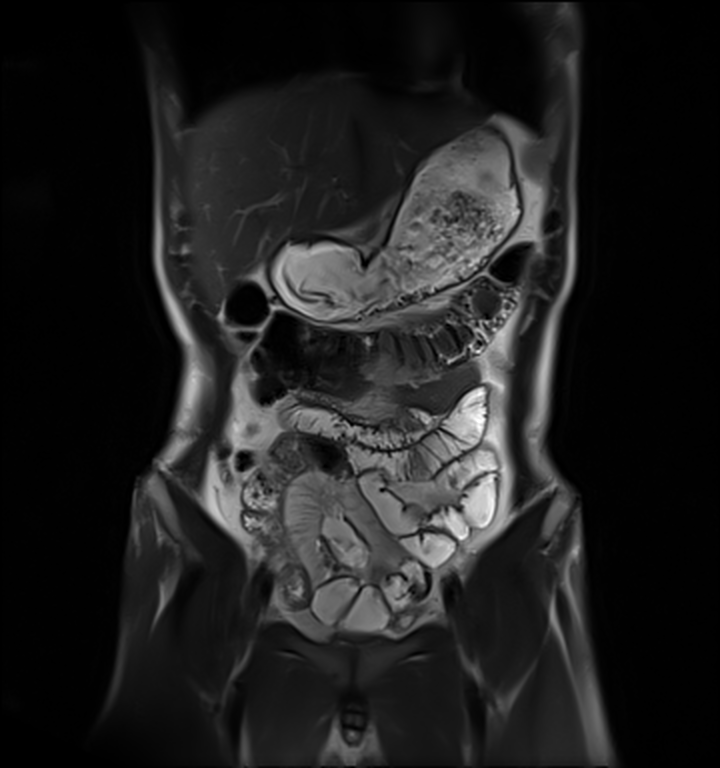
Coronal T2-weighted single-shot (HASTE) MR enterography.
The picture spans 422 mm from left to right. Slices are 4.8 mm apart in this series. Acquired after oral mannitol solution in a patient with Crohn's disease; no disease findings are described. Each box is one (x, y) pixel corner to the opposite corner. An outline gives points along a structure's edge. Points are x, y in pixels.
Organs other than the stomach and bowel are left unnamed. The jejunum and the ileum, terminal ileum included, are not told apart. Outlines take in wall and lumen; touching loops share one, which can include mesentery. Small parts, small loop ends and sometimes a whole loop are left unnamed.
Seen on this image: the stomach on both sides of the midline, the small intestine on both sides of the midline, the cecum to the right of the midline and the transverse colon on both sides of the midline.
{"stomach": "outline 476,124 491,124 505,134 523,194 523,217 517,229 479,273 421,301 364,315 351,323 312,321 274,297 266,279 266,262 280,242 286,238 333,236 353,244 364,254 373,252 386,237 388,224 418,160 436,144", "small intestine": "outline 468,356 475,356 481,379 491,388 485,441 497,454 501,474 499,503 491,525 474,531 457,546 447,563 431,572 431,591 421,602 417,619 403,631 365,637 344,635 316,621 307,609 288,609 282,599 278,570 282,564 295,560 307,568 314,582 318,579 320,554 316,538 326,514 339,512 347,516 367,540 371,559 361,572 364,580 377,580 395,570 402,552 360,495 354,478 338,479 317,465 296,477 285,492 285,537 279,545 268,547 242,529 242,484 268,461 268,450 282,433 278,421 282,400 327,378 342,364 355,364 371,378 369,395 359,403 333,407 350,418 377,424 398,415 396,392 400,386 415,386 435,378 436,372, excluding the area inside outline 396,482 439,482 455,490 457,497 451,503 422,511 417,505 404,501 392,489", "cecum": "box (210, 438) to (243, 483)", "transverse colon": "outline 516,242 531,242 533,255 519,284 515,309 481,353 462,357 423,379 414,379 387,363 378,363 371,373 355,363 342,363 327,377 301,391 292,391 271,407 260,407 252,399 252,372 248,367 252,348 238,339 236,330 224,319 228,292 238,280 255,280 269,296 274,310 291,312 312,324 348,330 403,326 412,318 447,306 458,290 486,273 494,256"}